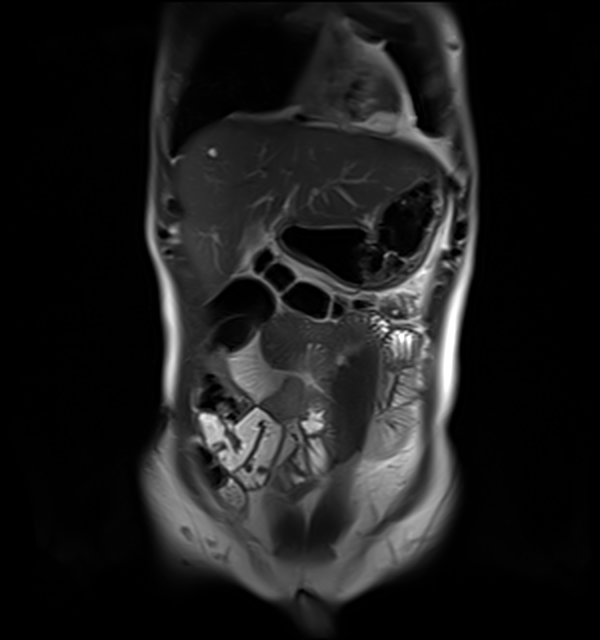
Magnetic resonance enterography at 3 T, coronal T2 HASTE.
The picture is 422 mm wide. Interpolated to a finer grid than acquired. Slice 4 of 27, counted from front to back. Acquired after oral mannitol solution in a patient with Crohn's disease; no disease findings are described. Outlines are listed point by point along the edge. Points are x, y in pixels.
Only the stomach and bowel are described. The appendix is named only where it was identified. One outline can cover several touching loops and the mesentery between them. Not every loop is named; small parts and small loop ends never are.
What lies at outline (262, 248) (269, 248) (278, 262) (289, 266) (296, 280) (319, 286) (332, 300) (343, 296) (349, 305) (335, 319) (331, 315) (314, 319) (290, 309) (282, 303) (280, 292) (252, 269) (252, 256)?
Transverse colon.
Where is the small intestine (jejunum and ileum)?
Outline (242, 274) (253, 274) (273, 286) (278, 314) (295, 314) (314, 322) (337, 324) (344, 317) (344, 310) (373, 310) (387, 318) (390, 324) (409, 324) (423, 334) (423, 345) (419, 350) (423, 379) (415, 392) (415, 399) (405, 406) (413, 418) (407, 445) (387, 459) (368, 457) (363, 451) (356, 451) (349, 459) (341, 463) (336, 461) (327, 473) (318, 475) (311, 487) (299, 495) (280, 491) (274, 483) (278, 464) (288, 455) (288, 448) (284, 447) (271, 468) (269, 481) (247, 494) (245, 509) (226, 509) (216, 501) (206, 479) (210, 468) (202, 465) (192, 449) (194, 444) (204, 445) (196, 423) (196, 404) (204, 385) (196, 365) (196, 346) (204, 332) (210, 329) (204, 304) (232, 278), minus the area inside outline (258, 336) (261, 353) (272, 370) (311, 374) (315, 383) (329, 395) (295, 375) (290, 375) (283, 380) (281, 389) (264, 397) (259, 403) (254, 403) (243, 389) (234, 385) (234, 378) (226, 365) (226, 356) (245, 348), outline (334, 354) (345, 356) (345, 359) (347, 361) (345, 363) (338, 363) (336, 365) (336, 356) and outline (386, 370) (388, 372) (391, 372) (391, 379) (393, 380) (393, 383) (391, 384) (391, 389) (389, 390) (387, 397) (386, 397) (386, 386) (388, 385) (388, 376) (386, 375).
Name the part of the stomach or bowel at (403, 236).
Stomach.
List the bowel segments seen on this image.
This slice shows the stomach, the small intestine (jejunum and ileum) on both sides of the midline and the transverse colon on both sides of the midline.